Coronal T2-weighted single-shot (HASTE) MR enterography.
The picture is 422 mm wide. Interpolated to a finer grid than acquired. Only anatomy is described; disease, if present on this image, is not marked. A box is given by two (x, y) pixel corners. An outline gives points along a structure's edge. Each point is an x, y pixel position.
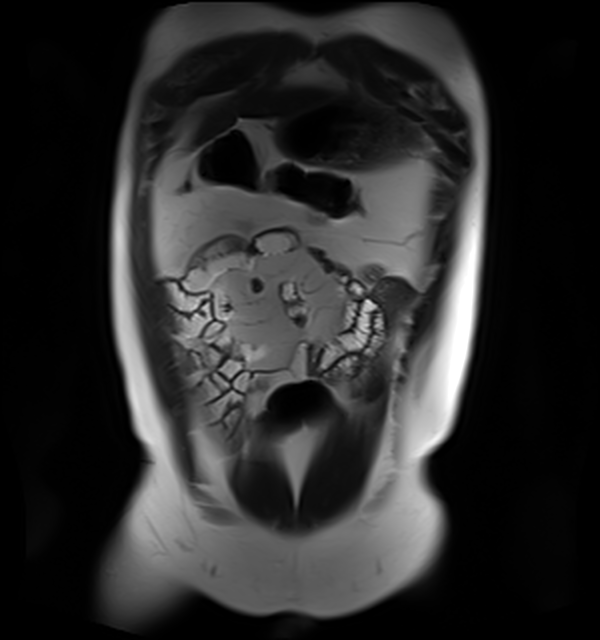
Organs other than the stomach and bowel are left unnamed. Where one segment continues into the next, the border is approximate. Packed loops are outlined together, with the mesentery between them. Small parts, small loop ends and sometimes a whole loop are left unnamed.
Seen on this image: the stomach, the small intestine (jejunum and ileum) on both sides, the transverse colon on both sides and the sigmoid colon.
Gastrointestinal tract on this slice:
- Stomach: box (276, 100)-(417, 171)
- Small intestine (jejunum and ileum): outline (270, 228) (295, 230) (299, 245) (287, 253) (256, 255) (249, 269) (230, 269) (213, 284) (225, 290) (233, 306) (233, 315) (227, 322) (233, 349) (237, 350) (242, 344) (252, 348) (260, 344) (265, 346) (265, 353) (248, 370) (287, 368) (298, 342) (307, 340) (321, 346) (333, 342) (344, 327) (342, 314) (348, 294) (336, 278) (326, 273) (308, 253) (308, 248) (323, 250) (332, 262) (345, 266) (356, 278) (362, 277) (366, 266) (377, 264) (383, 268) (384, 276) (407, 280) (415, 297) (395, 337) (377, 352) (369, 362) (367, 373) (359, 381) (332, 385) (319, 377) (308, 377) (292, 379) (275, 391) (273, 387) (252, 391) (245, 398) (243, 417) (233, 437) (222, 439) (214, 433) (204, 415) (202, 402) (194, 393) (194, 386) (214, 366) (184, 371) (178, 365) (178, 342) (164, 280) (179, 278) (194, 254) (218, 236) (233, 234) (249, 242) (258, 232), not counting the area inside outline (192, 340) (199, 340) (203, 345) (196, 345) (195, 347) (186, 347) (184, 345) (184, 342) (191, 342); box (278, 280)-(307, 327)
- Transverse colon: outline (236, 128) (249, 138) (262, 176) (284, 162) (306, 170) (329, 170) (345, 176) (353, 182) (356, 190) (361, 190) (359, 197) (365, 215) (332, 219) (317, 209) (269, 191) (250, 193) (231, 185) (208, 185) (196, 177) (195, 165) (191, 191) (176, 193) (174, 190) (182, 185) (188, 162) (204, 146)
- Sigmoid colon: box (266, 380)-(341, 433)